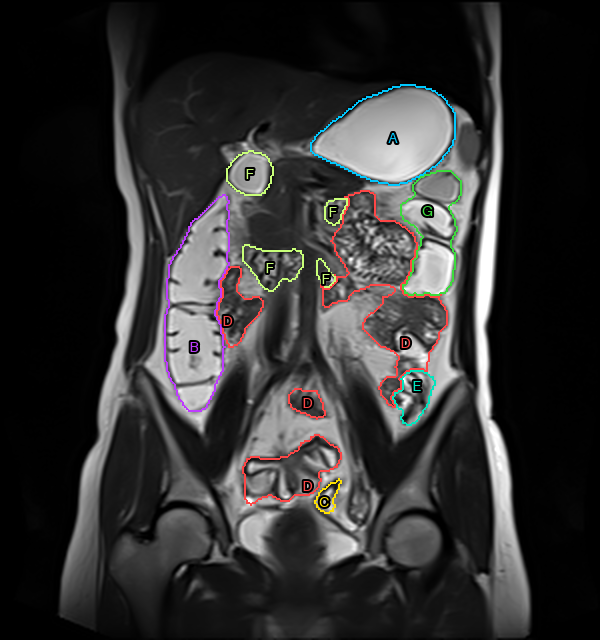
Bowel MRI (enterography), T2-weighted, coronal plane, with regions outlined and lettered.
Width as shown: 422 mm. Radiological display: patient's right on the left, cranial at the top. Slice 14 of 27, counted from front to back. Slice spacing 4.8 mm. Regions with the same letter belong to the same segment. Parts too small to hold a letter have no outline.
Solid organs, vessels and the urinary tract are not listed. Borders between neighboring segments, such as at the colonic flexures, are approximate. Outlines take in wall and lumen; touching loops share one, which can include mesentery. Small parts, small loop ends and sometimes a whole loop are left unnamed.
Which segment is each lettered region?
A: stomach
B: ascending colon
C: sigmoid colon
D: small intestine
E: descending colon
F: duodenum
G: transverse colon